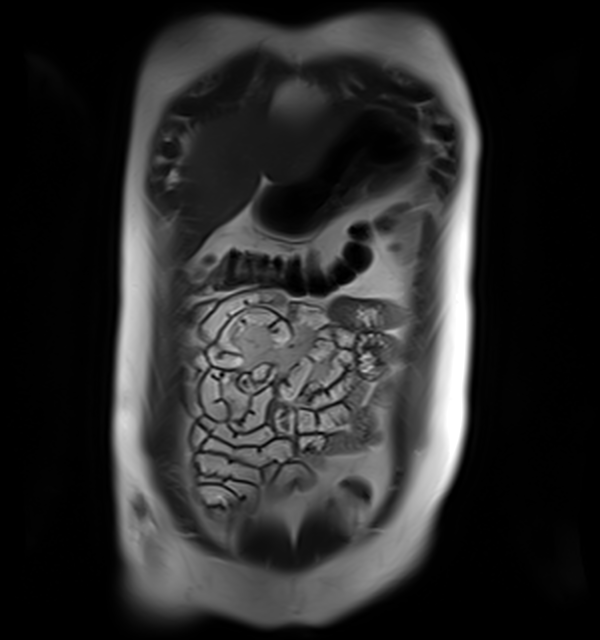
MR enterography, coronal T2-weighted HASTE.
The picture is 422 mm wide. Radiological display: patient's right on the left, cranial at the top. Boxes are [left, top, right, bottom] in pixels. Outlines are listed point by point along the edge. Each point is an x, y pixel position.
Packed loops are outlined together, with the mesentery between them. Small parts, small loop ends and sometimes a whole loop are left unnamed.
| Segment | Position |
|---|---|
| stomach | outline 366,108 389,110 415,126 419,136 419,155 411,177 383,195 362,197 330,219 319,231 305,237 278,235 260,225 254,217 254,204 262,192 268,186 291,184 305,178 348,120 |
| small intestine | outline 250,288 271,290 286,300 315,304 324,310 338,296 377,298 397,304 405,312 405,321 399,327 388,329 387,333 403,346 403,357 390,363 377,381 367,384 365,399 398,370 405,368 407,371 401,376 391,403 375,410 375,429 381,436 375,445 368,445 355,453 328,455 323,467 316,467 306,459 307,465 315,472 313,487 292,491 279,499 268,497 266,488 262,487 259,503 253,511 232,511 229,521 216,521 194,495 192,450 188,445 188,432 194,420 186,404 196,397 198,383 192,375 190,358 196,348 204,347 196,333 198,324 192,308 198,302 212,298 219,300, not counting the area inside outline 248,326 265,328 276,346 285,346 292,341 294,326 311,330 315,337 309,349 280,377 276,364 271,361 262,361 251,369 244,369 244,356 238,345 238,338 and outline 322,362 327,362 327,365 329,366 325,377 322,377 321,379 312,379 312,374 314,373 316,364 321,364 |
| transverse colon | outline 358,222 365,222 371,228 371,235 363,243 373,252 373,263 351,283 325,297 294,297 273,287 240,287 231,291 198,289 204,281 204,276 200,275 202,258 206,254 221,258 230,248 286,258 305,258 310,252 315,252 321,269 325,270 342,253 344,244 350,241 348,228; outline 402,202 407,202 409,209 401,214 393,231 378,233 374,220 |
| sigmoid colon | box [340, 478, 371, 505] |